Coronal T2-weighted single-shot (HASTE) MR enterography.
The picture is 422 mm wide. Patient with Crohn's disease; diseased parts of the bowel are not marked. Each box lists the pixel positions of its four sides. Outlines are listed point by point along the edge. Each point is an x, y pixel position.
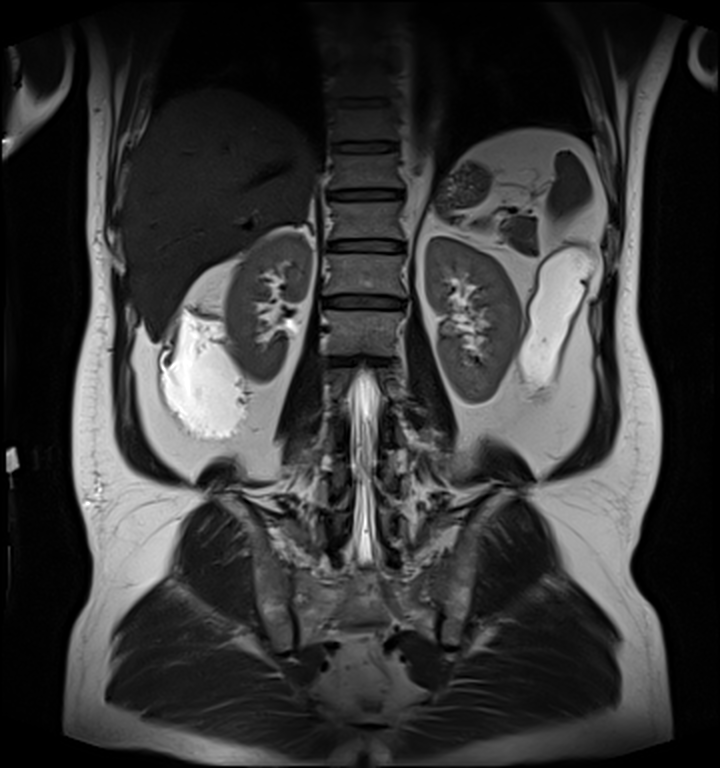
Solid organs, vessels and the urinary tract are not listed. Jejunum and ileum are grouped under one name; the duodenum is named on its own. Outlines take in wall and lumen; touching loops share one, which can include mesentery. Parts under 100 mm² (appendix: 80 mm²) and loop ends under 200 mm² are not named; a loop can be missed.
This slice shows the stomach on the patient's left, the ascending colon on the patient's right and the descending colon on the patient's left.
{"stomach": "box left=434, top=158, right=493, bottom=209", "ascending colon": "box left=156, top=300, right=249, bottom=441", "descending colon": "outline (566, 242) (593, 244) (597, 254) (595, 273) (567, 342) (557, 381) (547, 391) (530, 395) (516, 369) (526, 323) (526, 300) (538, 262)"}